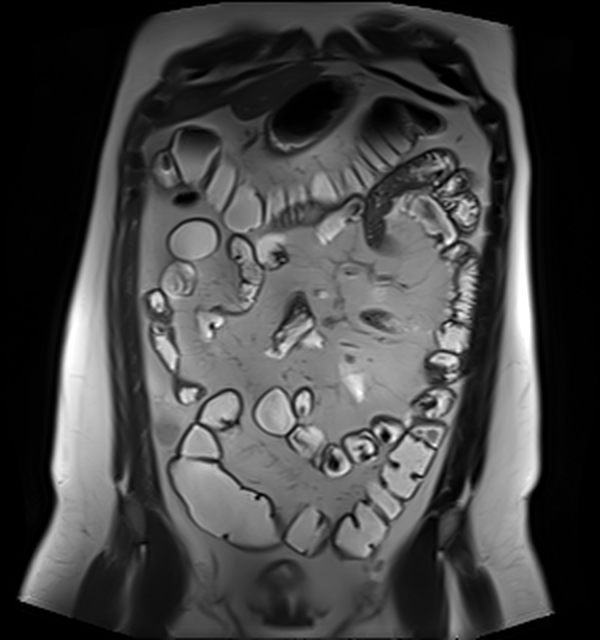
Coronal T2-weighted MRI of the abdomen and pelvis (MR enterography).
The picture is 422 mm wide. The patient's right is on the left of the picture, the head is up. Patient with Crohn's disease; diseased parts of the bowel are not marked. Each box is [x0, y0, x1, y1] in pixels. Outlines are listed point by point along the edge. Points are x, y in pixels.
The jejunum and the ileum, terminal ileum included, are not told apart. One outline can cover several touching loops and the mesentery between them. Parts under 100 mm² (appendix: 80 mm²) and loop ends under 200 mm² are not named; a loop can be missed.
The slice passes through the stomach, the small intestine on both sides of the midline, the transverse colon on both sides of the midline, the descending colon to the left of the midline and the sigmoid colon on both sides of the midline.
The stomach is seen at box [264, 74, 357, 157].
The small intestine appears in 5 parts: outline 188,218 211,220 219,230 221,241 209,257 193,262 197,272 193,293 171,300 171,325 181,354 179,375 186,380 199,382 205,388 205,395 199,401 182,405 174,399 172,376 150,345 150,318 142,298 150,288 158,285 160,272 172,259 166,249 168,232; outline 430,148 449,148 455,152 459,165 473,172 473,191 481,204 477,229 465,238 479,254 479,289 471,322 471,343 461,358 463,377 453,384 457,397 441,421 414,421 397,443 380,447 373,461 354,465 343,477 328,477 312,467 305,457 292,451 283,437 262,431 252,419 252,408 256,400 274,386 283,388 290,396 298,388 309,386 315,403 313,411 301,421 319,426 330,442 339,442 344,434 365,428 376,414 407,420 410,402 428,387 424,358 436,349 434,330 448,317 448,300 452,297 454,270 438,257 434,240 424,233 417,221 401,213 392,213 385,220 385,231 395,242 393,253 387,255 368,247 361,223 346,225 333,241 325,245 318,243 311,225 294,225 285,230 289,261 279,269 265,272 261,291 249,311 228,315 211,341 200,337 194,316 198,308 218,304 229,306 236,299 240,281 238,268 226,255 226,240 232,232 255,238 292,208 308,204 335,208 354,194 367,194 402,162; outline 296,292 305,294 315,316 315,327 323,334 325,345 321,349 296,347 283,359 270,359 264,355 264,350 272,343 272,334 284,319 286,306; box [340, 368, 365, 401]; box [360, 308, 399, 331].
Transverse colon: outline 384,94 415,100 439,112 447,125 437,135 422,137 411,153 367,193 348,195 335,207 308,203 288,209 271,225 262,225 245,233 228,231 220,216 205,201 198,201 191,207 174,205 172,196 154,183 150,173 152,156 168,145 172,132 180,126 197,124 213,128 219,134 223,153 235,162 239,179 249,182 260,192 274,184 307,182 316,170 333,170 350,159 356,151 362,114 374,98.
Descending colon: outline 414,422 443,422 447,431 415,495 403,502 403,511 384,527 382,518 364,499 366,488 378,479 388,452.
The sigmoid colon lies at outline 224,388 239,390 243,417 241,425 232,425 217,440 221,446 223,467 242,486 267,494 279,515 286,520 304,504 313,504 335,524 340,516 352,511 358,500 365,500 381,518 381,525 384,528 389,526 371,559 340,559 329,545 313,557 300,555 287,545 259,553 242,551 223,539 204,533 192,523 168,481 166,466 180,432 194,417 198,406 206,396.